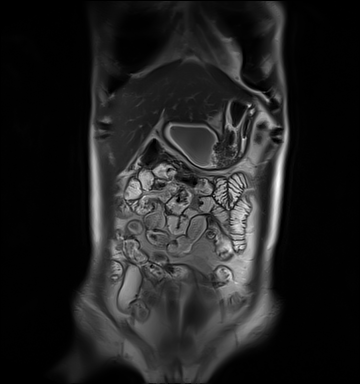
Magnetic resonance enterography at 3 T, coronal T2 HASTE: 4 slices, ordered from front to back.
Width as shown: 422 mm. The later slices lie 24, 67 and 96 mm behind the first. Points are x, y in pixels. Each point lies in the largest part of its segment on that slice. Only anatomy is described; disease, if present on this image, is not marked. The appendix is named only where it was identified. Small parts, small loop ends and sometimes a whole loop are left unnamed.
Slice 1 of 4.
Stomach (200, 144), small intestine (237, 226), cecum (116, 271), transverse colon (153, 154), descending colon (239, 300).
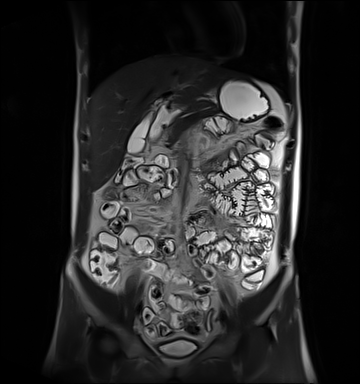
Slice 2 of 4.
Stomach (243, 101), duodenum (164, 116), small intestine (266, 162), cecum (102, 271), ascending colon (109, 243), transverse colon (263, 139), descending colon (251, 281), sigmoid colon (208, 325).
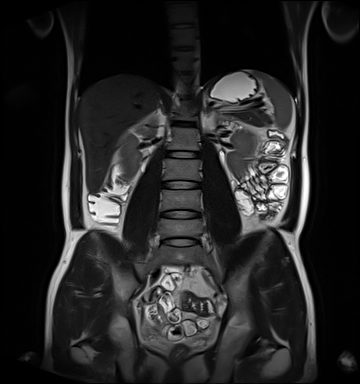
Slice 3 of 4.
Stomach (237, 87), small intestine (277, 191), ascending colon (105, 207), descending colon (271, 133), sigmoid colon (204, 306), rectum (180, 351).
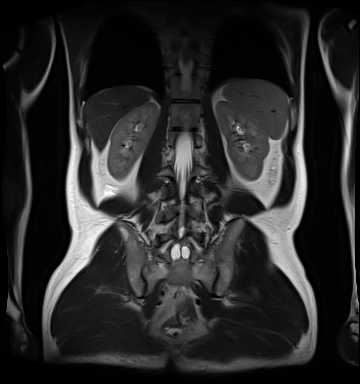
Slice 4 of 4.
Rectum (185, 312).
Course from stomach to rectum: stomach on slices 1, 2 and 3; duodenum on slice 2; small intestine on slices 1, 2 and 3; cecum on slices 1 and 2; ascending colon on slices 2 and 3; transverse colon on slices 1 and 2; descending colon on slices 1, 2 and 3; sigmoid colon on slices 2 and 3; rectum on slices 3 and 4.